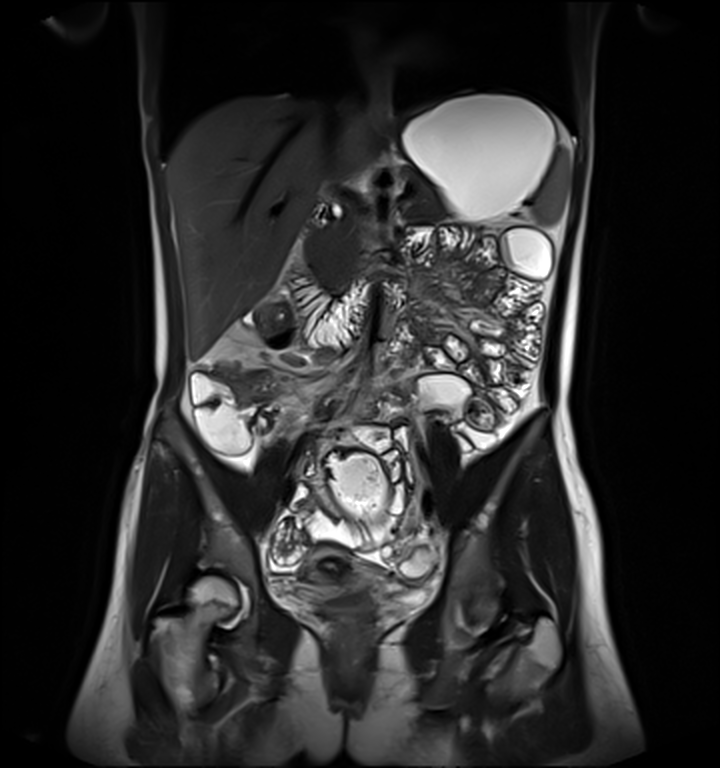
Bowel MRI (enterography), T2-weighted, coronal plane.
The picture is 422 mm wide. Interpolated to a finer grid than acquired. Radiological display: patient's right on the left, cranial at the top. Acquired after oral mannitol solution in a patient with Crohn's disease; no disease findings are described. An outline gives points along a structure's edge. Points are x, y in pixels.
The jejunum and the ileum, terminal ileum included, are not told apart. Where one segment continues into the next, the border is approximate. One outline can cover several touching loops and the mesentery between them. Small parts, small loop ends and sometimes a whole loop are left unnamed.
The stomach lies at outline 464,92 523,94 551,114 559,132 553,167 531,203 517,215 487,227 452,219 434,188 398,149 398,132 408,118 448,96.
The duodenum lies in 2 separate regions: outline 406,222 433,224 435,233 433,241 413,258 411,267 401,272 407,296 401,313 395,317 384,313 384,288 376,285 365,329 349,349 310,349 302,341 296,308 284,285 286,270 294,262 303,262 330,294 339,294 358,276 379,280 392,271 398,230; outline 318,202 327,204 329,223 323,229 302,235 302,226.
The small intestine (jejunum and ileum) appears in 3 parts: outline 240,366 261,368 281,384 279,401 285,409 275,427 265,435 252,431 258,408 244,409 236,401 232,380; outline 400,416 411,428 407,457 413,466 415,489 401,516 397,539 377,553 354,553 337,545 314,545 314,540 304,531 304,524 288,507 294,486 305,480 305,476 311,491 330,514 366,528 383,524 390,515 388,508 394,495 392,480 382,458 371,449 362,447 352,430 356,424 370,420 376,426 387,426; outline 454,222 493,234 501,261 514,274 537,282 543,302 541,351 531,372 529,391 499,437 469,457 462,457 448,426 436,414 465,416 464,404 472,395 472,386 451,371 430,369 418,375 417,367 388,351 394,326 408,301 404,290 410,298 422,295 422,272 412,265 414,258 434,241 436,226, excluding the area inside outline 468,310 475,310 475,313 469,317 466,317 465,319 462,319 460,316 463,316 and outline 450,320 459,320 461,325 467,330 467,333 471,339 466,339 463,335 456,333 452,327 452,324 450,323.
The cecum occupies outline 192,408 204,416 215,416 220,412 249,412 257,408 251,422 251,453 245,459 224,457 196,427.
The ascending colon lies in 2 separate regions: outline 204,362 231,362 239,366 231,387 237,405 249,411 220,411 215,415 204,415 192,407 186,395 186,380 190,372; outline 278,300 287,300 295,308 295,323 289,345 270,349 253,333 248,333 240,320 248,310 275,304.
Descending colon: outline 512,224 535,226 553,242 555,261 547,279 536,281 522,277 504,263 500,234.
The sigmoid colon lies in 2 separate regions: outline 354,446 377,454 391,480 389,515 379,525 366,527 344,519 324,483 322,458 326,452; outline 430,370 451,372 471,386 471,393 463,404 465,415 424,411 414,403 387,425 376,425 370,419 374,402 392,384 427,374.